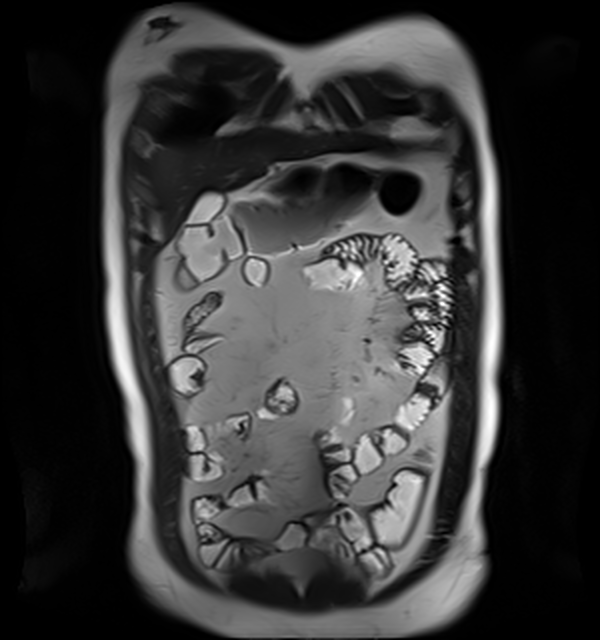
Magnetic resonance enterography at 3 T, coronal T2 HASTE.
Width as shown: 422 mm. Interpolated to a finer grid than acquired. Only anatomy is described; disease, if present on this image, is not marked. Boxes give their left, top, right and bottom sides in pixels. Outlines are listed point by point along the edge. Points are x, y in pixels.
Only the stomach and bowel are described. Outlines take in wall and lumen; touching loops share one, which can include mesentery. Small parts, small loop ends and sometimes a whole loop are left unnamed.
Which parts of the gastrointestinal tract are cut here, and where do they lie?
The slice passes through the stomach, the small intestine (jejunum and ileum) on both sides of the midline, the ascending colon to the right of the midline, the transverse colon on both sides of the midline and the sigmoid colon to the left of the midline.
The stomach occupies box left=266, top=166, right=327, bottom=197.
Small intestine (jejunum and ileum), 4 separate parts: outline (208, 292) (221, 294) (219, 307) (205, 320) (205, 325) (210, 330) (221, 334) (221, 339) (201, 354) (207, 364) (205, 387) (191, 400) (187, 417) (198, 426) (213, 426) (232, 414) (249, 412) (251, 429) (245, 441) (235, 435) (216, 437) (207, 451) (219, 452) (223, 456) (225, 471) (215, 481) (196, 483) (184, 471) (186, 450) (182, 443) (182, 428) (176, 425) (178, 420) (174, 415) (168, 364) (182, 353) (180, 344) (184, 337) (184, 314); outline (358, 232) (397, 232) (413, 244) (420, 258) (443, 258) (457, 290) (453, 343) (449, 352) (449, 387) (441, 403) (411, 434) (407, 449) (386, 457) (383, 465) (373, 473) (362, 475) (347, 498) (347, 503) (359, 510) (373, 545) (389, 552) (393, 569) (381, 579) (372, 579) (357, 565) (332, 563) (307, 547) (287, 553) (270, 551) (239, 573) (220, 573) (204, 567) (196, 553) (198, 538) (190, 519) (192, 498) (204, 494) (225, 496) (250, 474) (267, 470) (267, 481) (273, 492) (271, 503) (226, 509) (213, 518) (213, 523) (232, 536) (256, 540) (275, 538) (286, 522) (297, 520) (308, 512) (325, 510) (332, 501) (324, 487) (324, 468) (318, 459) (318, 448) (312, 441) (314, 432) (335, 426) (341, 439) (346, 444) (353, 444) (360, 434) (389, 424) (396, 408) (414, 389) (416, 378) (408, 375) (394, 359) (398, 349) (396, 336) (412, 318) (406, 311) (402, 296) (386, 287) (384, 268) (379, 259) (370, 259) (365, 264) (365, 279) (351, 291) (316, 291) (300, 277) (300, 268) (317, 260) (328, 244); box left=240, top=254, right=269, bottom=287; box left=254, top=378, right=299, bottom=419.
The ascending colon is seen at outline (182, 260) (199, 282) (195, 289) (187, 293) (180, 293) (172, 287) (172, 270).
The transverse colon is seen at outline (338, 162) (413, 172) (423, 178) (423, 193) (405, 215) (390, 215) (374, 195) (337, 233) (320, 239) (315, 245) (291, 253) (270, 253) (261, 257) (255, 253) (242, 255) (232, 259) (217, 277) (205, 283) (198, 281) (183, 259) (178, 263) (180, 258) (174, 244) (184, 226) (205, 224) (214, 214) (229, 214) (238, 202) (261, 200) (272, 206) (283, 206) (282, 200) (288, 196) (301, 198) (313, 192) (328, 173) (328, 168).
The sigmoid colon is seen at box left=360, top=466, right=431, bottom=551.